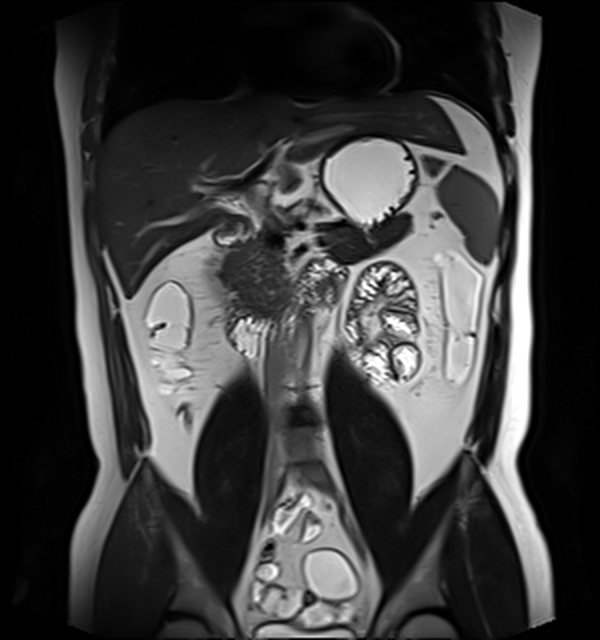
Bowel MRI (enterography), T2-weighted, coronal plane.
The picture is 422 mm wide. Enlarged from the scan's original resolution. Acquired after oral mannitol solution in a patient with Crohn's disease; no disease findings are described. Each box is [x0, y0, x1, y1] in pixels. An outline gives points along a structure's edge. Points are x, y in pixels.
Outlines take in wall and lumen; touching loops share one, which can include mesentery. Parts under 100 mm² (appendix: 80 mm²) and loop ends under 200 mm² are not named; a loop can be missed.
This slice shows the stomach on both sides of the midline, the duodenum, the jejunum/ileum on both sides of the midline, the appendix to the right of the midline, the ascending colon to the right of the midline, the descending colon to the left of the midline and the sigmoid colon.
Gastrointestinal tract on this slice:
- Stomach: outline 230,216 247,216 251,220 251,227 242,225 233,235 214,241 212,234; box [318, 134, 419, 227]
- Duodenum: outline 242,226 253,228 253,237 249,243 231,247 216,245 218,240 233,236; outline 320,254 333,256 349,272 337,299 298,319 291,333 280,331 268,339 255,359 242,357 226,339 222,308 216,294 220,290 233,294 240,306 254,314 279,316 288,303 288,280 295,278 310,258
- Jejunum/ileum: outline 268,538 275,540 275,561 281,566 281,575 275,581 280,586 307,590 314,598 330,606 349,602 353,606 353,617 317,631 304,631 291,621 280,621 262,613 250,601 248,588 254,579 260,548; box [268, 492, 323, 543]; outline 380,260 399,264 411,276 419,304 419,333 413,341 421,350 421,367 411,379 395,385 372,385 364,372 352,363 350,346 342,333 344,312 358,274 368,264, not counting the area inside outline 378,296 387,298 387,303 377,310 379,331 370,335 370,330 364,323 364,310
- Appendix: box [176, 402, 193, 431]
- Ascending colon: box [144, 280, 195, 395]
- Descending colon: box [432, 248, 485, 387]
- Sigmoid colon: box [302, 548, 361, 605]